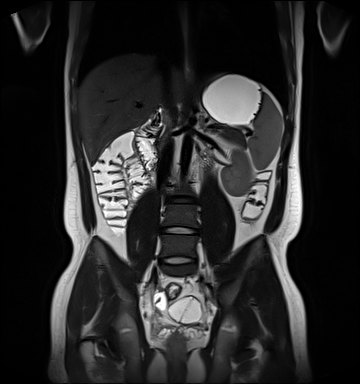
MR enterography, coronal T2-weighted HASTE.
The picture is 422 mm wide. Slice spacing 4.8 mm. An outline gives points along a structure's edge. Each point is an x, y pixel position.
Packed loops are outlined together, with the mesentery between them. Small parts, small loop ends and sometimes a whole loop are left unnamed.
This slice shows the stomach on the patient's left, the duodenum on the patient's right, the small intestine on both sides of the midline, the ascending colon on the patient's right, the descending colon on the patient's left, the sigmoid colon and the rectum.
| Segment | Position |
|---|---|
| stomach | outline (227, 73) (239, 73) (254, 79) (259, 83) (263, 92) (260, 110) (255, 118) (246, 125) (229, 126) (221, 124) (215, 121) (201, 104) (200, 97) (203, 89) (211, 81) |
| duodenum | outline (159, 107) (162, 109) (160, 113) (162, 128) (156, 141) (158, 161) (155, 171) (145, 172) (136, 152) (137, 147) (134, 138) (134, 131) (144, 123) |
| small intestine | outline (133, 158) (138, 159) (145, 174) (149, 172) (151, 185) (141, 194) (140, 198) (134, 203) (132, 208) (128, 210) (127, 206) (130, 201) (124, 179) (125, 168) (123, 162) (126, 159); outline (157, 288) (160, 288) (164, 292) (167, 300) (167, 305) (163, 310) (158, 309) (152, 301) (153, 294); outline (205, 149) (207, 149) (211, 154) (212, 161) (209, 166) (205, 166) (202, 161) (201, 153) |
| ascending colon | outline (131, 130) (133, 131) (133, 154) (122, 162) (123, 179) (129, 201) (126, 206) (127, 215) (124, 230) (117, 234) (112, 231) (102, 215) (97, 201) (91, 166) (109, 143) |
| descending colon | outline (266, 169) (271, 170) (272, 174) (268, 184) (267, 200) (263, 212) (252, 224) (245, 225) (240, 215) (241, 207) (244, 200) (247, 198) (256, 173) |
| sigmoid colon | outline (170, 282) (178, 283) (182, 288) (176, 300) (186, 295) (192, 295) (200, 301) (202, 315) (196, 323) (183, 325) (174, 321) (168, 315) (168, 300) (164, 290) |
| rectum | outline (175, 332) (180, 333) (184, 339) (185, 352) (183, 354) (170, 356) (167, 352) (166, 339) (170, 335) (173, 335) |